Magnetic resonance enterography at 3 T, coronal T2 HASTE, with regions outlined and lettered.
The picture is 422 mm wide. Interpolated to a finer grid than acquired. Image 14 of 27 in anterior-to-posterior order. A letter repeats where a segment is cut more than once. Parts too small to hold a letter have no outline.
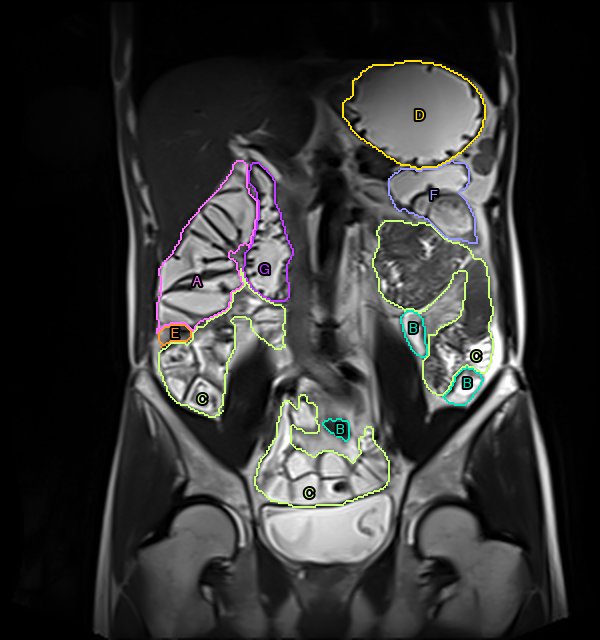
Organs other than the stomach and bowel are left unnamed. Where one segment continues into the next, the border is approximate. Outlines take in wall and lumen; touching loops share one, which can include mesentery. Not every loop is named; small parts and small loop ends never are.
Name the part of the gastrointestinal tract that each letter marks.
A: ascending colon
B: sigmoid colon
C: small intestine
D: stomach
E: cecum
F: descending colon
G: duodenum